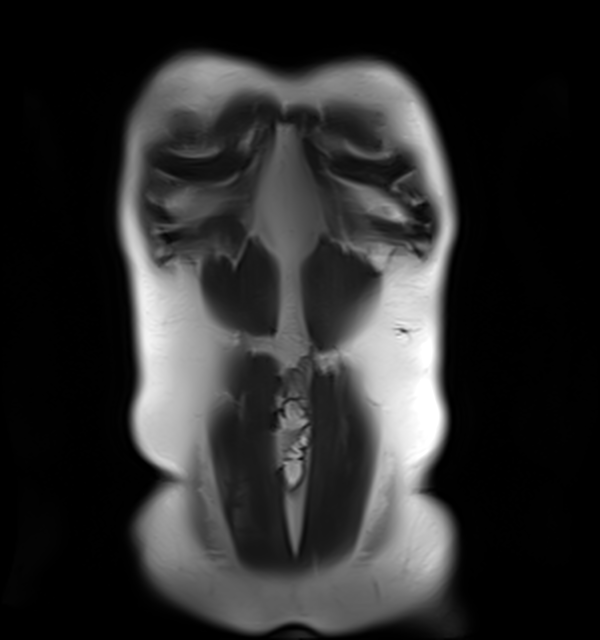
Coronal T2-weighted MRI of the abdomen and pelvis (MR enterography).
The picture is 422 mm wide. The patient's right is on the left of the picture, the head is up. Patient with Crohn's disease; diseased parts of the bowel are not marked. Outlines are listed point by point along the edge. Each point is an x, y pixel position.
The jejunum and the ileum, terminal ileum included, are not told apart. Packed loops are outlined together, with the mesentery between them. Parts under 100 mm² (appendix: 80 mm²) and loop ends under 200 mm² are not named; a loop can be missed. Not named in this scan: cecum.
This slice shows the small intestine (jejunum and ileum).
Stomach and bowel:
- Small intestine (jejunum and ileum): outline 306,356 311,358 311,369 303,386 303,395 307,402 311,437 305,452 303,479 295,489 288,489 280,475 280,464 294,434 278,429 276,410 284,399 282,394 288,372